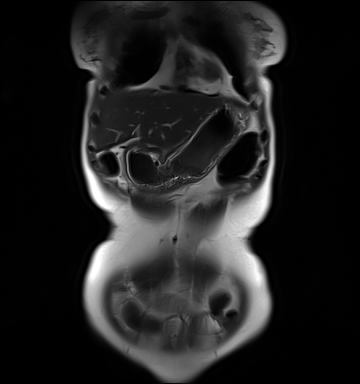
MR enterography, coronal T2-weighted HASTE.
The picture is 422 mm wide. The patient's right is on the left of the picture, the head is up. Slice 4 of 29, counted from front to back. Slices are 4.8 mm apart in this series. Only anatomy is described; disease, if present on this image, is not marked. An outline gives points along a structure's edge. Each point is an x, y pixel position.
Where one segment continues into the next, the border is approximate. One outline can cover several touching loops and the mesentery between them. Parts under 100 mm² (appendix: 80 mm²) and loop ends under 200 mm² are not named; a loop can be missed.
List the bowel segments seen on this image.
Seen on this image: the stomach on both sides, the small intestine (jejunum and ileum) on both sides, the transverse colon on both sides and the sigmoid colon on the left side.
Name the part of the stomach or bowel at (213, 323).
Small intestine (jejunum and ileum).
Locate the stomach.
Outline (228, 103) (235, 104) (247, 110) (249, 122) (244, 132) (231, 144) (203, 180) (166, 194) (146, 194) (141, 192) (128, 179) (123, 170) (123, 152) (131, 142) (138, 141) (147, 146) (153, 146) (160, 150) (163, 157) (172, 148) (182, 142) (212, 109).
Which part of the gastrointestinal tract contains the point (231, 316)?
Sigmoid colon.
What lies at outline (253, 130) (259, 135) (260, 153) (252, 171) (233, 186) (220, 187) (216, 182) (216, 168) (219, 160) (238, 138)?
Transverse colon.